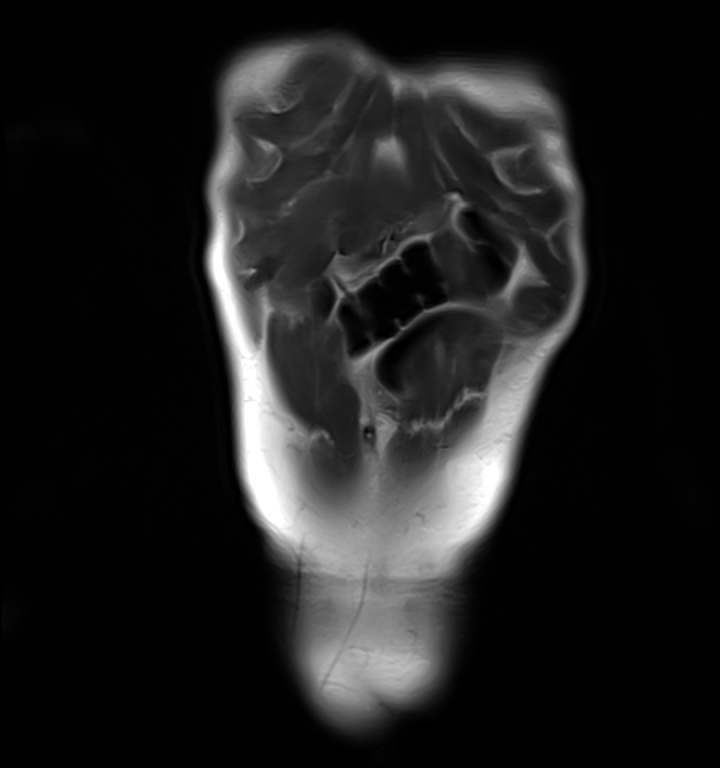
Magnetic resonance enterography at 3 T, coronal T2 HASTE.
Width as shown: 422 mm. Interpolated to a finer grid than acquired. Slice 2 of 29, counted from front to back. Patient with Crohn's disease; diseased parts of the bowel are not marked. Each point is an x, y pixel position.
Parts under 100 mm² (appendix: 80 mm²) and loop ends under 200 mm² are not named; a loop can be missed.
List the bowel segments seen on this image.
Seen on this image: the stomach, the transverse colon on both sides of the midline and the sigmoid colon.
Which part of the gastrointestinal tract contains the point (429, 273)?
Transverse colon.
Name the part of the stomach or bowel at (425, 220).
Stomach.
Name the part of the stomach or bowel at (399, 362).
Sigmoid colon.